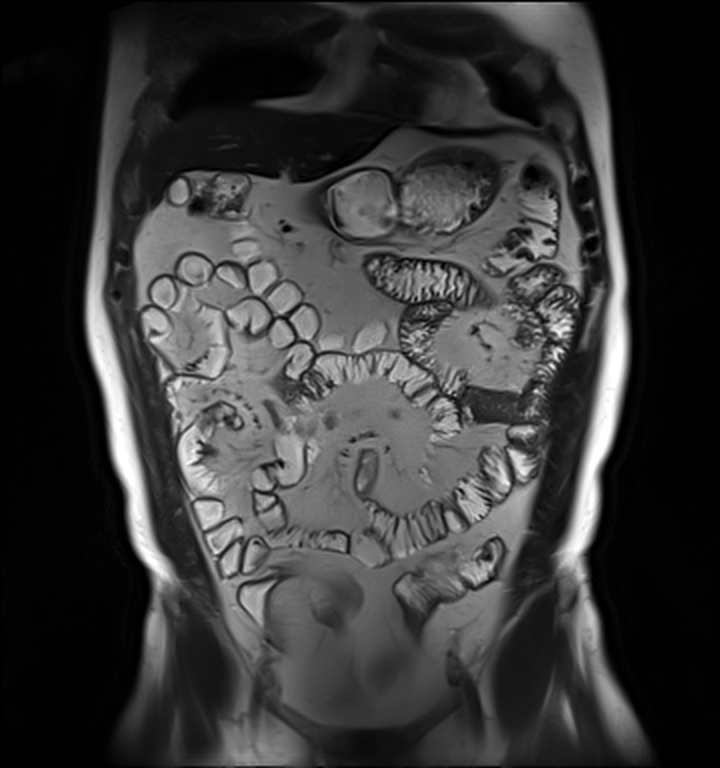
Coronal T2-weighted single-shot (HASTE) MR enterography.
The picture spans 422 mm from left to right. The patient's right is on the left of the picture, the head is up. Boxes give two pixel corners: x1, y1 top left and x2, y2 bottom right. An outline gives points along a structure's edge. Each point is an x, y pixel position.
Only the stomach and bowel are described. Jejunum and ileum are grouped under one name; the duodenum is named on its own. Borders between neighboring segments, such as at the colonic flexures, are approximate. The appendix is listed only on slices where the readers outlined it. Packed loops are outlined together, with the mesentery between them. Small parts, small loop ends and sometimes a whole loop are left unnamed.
The slice passes through the stomach on both sides, the small intestine (jejunum and ileum) on both sides, the transverse colon on both sides and the sigmoid colon on both sides.
The stomach lies at box x1=312 y1=146 x2=503 y2=245.
Small intestine (jejunum and ileum): outline 184,252 199,252 214,264 224,260 239,262 247,270 251,291 257,292 272,314 295,330 297,341 328,352 371,352 396,345 396,326 404,304 370,285 362,271 366,254 393,252 455,262 481,282 491,301 454,311 441,322 433,334 435,359 440,368 465,370 470,384 512,392 519,392 532,377 540,348 524,349 514,341 518,320 508,309 506,284 516,268 532,264 559,266 567,283 579,292 581,305 575,339 545,402 549,427 537,475 527,485 516,487 483,521 405,559 370,567 347,553 326,551 308,555 272,549 265,569 247,577 220,577 194,521 174,459 172,406 160,375 160,356 148,343 140,323 140,310 148,303 148,282 158,274 171,274 178,256, minus the area inside outline 212,284 219,284 225,290 225,303 196,301 193,306 197,319 203,324 207,345 197,357 174,365 164,355 164,348 174,331 170,314 185,308 196,288 207,288, outline 232,332 246,340 267,340 283,354 283,365 271,380 271,387 287,411 280,413 271,403 267,404 277,435 273,440 273,459 256,465 249,474 251,511 261,526 261,533 251,535 246,533 242,518 230,515 222,498 216,495 218,480 208,463 214,455 212,440 216,432 220,428 241,432 246,423 244,416 227,399 216,399 193,415 186,415 176,405 182,388 215,382 228,369 and outline 370,378 383,378 397,386 412,406 425,410 431,418 417,464 417,479 422,484 432,479 430,470 440,442 455,438 466,426 503,424 505,443 501,447 484,445 477,454 475,471 462,475 443,497 428,499 407,513 394,513 370,497 378,477 378,456 373,449 364,449 357,458 351,487 365,502 367,525 357,535 345,529 312,533 307,527 290,527 288,510 278,490 299,484 320,455 320,444 312,437 316,404 338,386 361,384.
The transverse colon lies in 2 separate regions: outline 226,170 243,172 251,178 251,191 245,200 247,215 253,220 261,253 277,264 281,277 299,284 305,290 305,301 317,304 323,323 344,338 355,336 360,328 383,322 389,328 389,339 381,349 348,351 346,345 345,351 328,351 298,341 296,330 272,313 257,291 252,291 248,270 232,253 234,234 230,222 209,215 190,215 184,205 188,182; outline 528,160 543,162 559,182 559,249 547,259 520,261 509,279 496,279 488,275 482,264 504,234 518,223 520,208 514,186 520,168.
The sigmoid colon lies in 3 separate regions: outline 274,564 295,568 299,575 293,581 283,582 271,606 271,631 264,635 260,626 238,607 236,586 248,576 267,574; box x1=312 y1=578 x2=361 y2=631; outline 492,536 501,536 507,544 499,577 477,591 468,591 457,601 440,603 421,635 412,637 404,627 400,604 392,593 396,578 423,568 436,556 449,558 455,554 469,558.